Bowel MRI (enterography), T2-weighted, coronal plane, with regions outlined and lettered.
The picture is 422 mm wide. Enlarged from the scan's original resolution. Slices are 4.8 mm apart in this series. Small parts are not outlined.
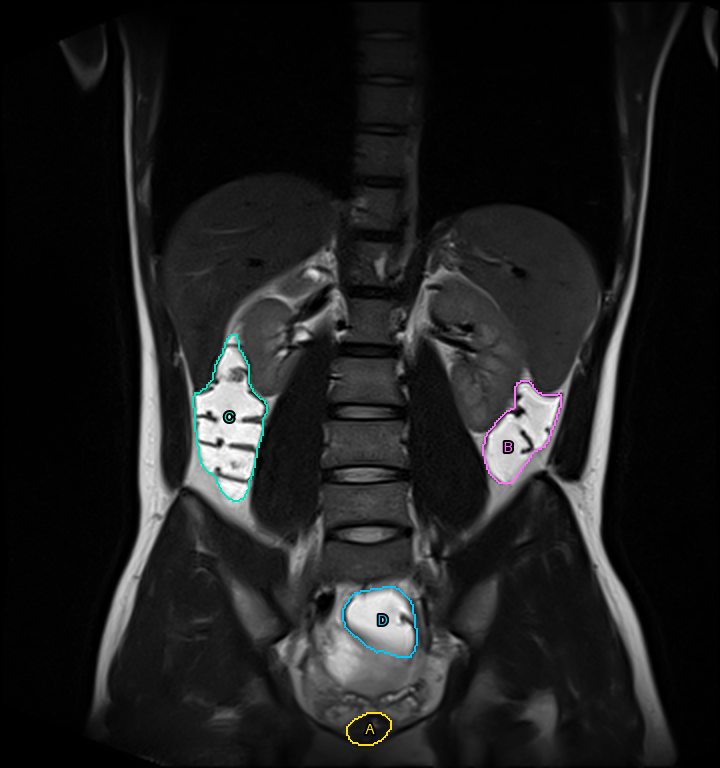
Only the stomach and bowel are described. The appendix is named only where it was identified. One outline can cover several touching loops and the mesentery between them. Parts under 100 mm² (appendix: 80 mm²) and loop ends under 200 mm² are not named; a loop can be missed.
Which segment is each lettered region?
A: rectum
B: descending colon
C: ascending colon
D: sigmoid colon